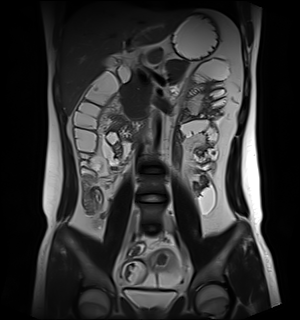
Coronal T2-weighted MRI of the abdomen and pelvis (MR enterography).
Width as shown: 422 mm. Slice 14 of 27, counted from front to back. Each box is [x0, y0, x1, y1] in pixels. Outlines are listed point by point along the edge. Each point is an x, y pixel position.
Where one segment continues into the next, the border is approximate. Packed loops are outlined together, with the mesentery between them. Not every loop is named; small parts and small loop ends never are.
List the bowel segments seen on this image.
The slice passes through the stomach to the left of the midline, the duodenum on both sides of the midline, the jejunum/ileum on both sides of the midline, the cecum to the right of the midline, the ascending colon to the right of the midline, the transverse colon to the right of the midline, the descending colon to the left of the midline and the sigmoid colon on both sides of the midline.
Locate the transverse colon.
Box [90, 70, 119, 91].
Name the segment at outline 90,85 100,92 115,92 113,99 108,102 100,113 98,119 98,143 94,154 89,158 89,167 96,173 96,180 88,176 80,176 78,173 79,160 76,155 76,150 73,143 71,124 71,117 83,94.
Ascending colon.
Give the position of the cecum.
Outline 83,179 91,184 92,187 88,190 88,194 97,204 97,213 92,216 88,216 84,208 81,205.
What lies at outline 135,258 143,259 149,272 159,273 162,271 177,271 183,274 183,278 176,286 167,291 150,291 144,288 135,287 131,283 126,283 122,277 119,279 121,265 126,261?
Sigmoid colon.
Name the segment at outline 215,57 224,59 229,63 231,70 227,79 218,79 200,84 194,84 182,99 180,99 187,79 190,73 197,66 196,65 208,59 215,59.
Descending colon.
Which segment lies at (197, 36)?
Stomach.